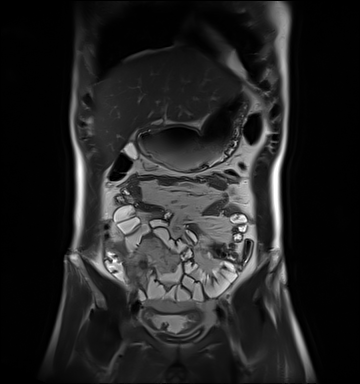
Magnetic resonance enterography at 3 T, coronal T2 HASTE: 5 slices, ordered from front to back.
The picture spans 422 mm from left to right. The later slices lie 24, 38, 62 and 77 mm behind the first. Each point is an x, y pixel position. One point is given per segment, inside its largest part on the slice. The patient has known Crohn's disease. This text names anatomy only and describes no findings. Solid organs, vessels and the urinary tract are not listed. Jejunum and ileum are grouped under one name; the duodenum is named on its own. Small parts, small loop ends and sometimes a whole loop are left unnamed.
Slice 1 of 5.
Stomach (183, 149), jejunum/ileum (233, 276), cecum (113, 262), ascending colon (105, 236), transverse colon (220, 182), descending colon (248, 247), sigmoid colon (218, 250).
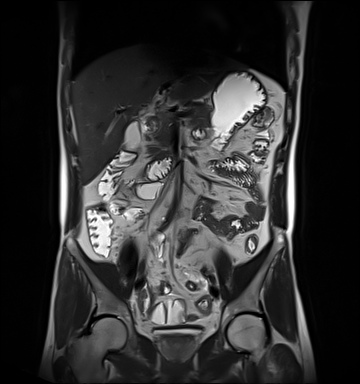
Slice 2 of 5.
Stomach (240, 95), duodenum (157, 169), jejunum/ileum (239, 164), ascending colon (100, 225), transverse colon (108, 184), descending colon (251, 243), sigmoid colon (186, 236).
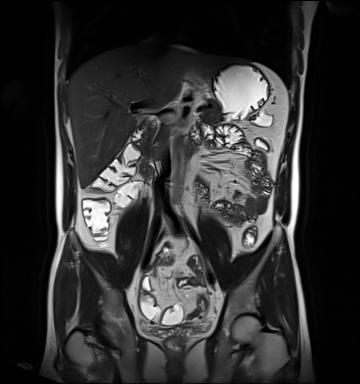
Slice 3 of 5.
Stomach (241, 89), duodenum (152, 122), jejunum/ileum (231, 140), ascending colon (96, 211), transverse colon (130, 155), descending colon (249, 237), sigmoid colon (164, 257), rectum (176, 344).
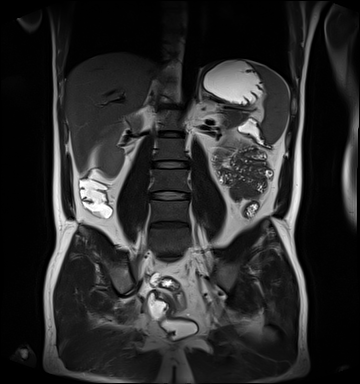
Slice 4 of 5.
Stomach (235, 81), jejunum/ileum (225, 164), ascending colon (93, 187), descending colon (250, 128), sigmoid colon (167, 282), rectum (177, 328).
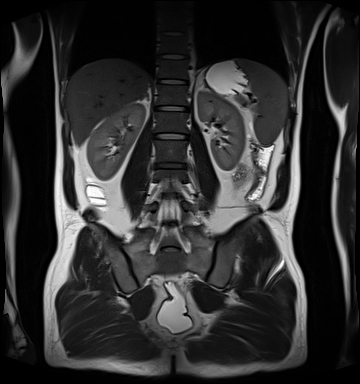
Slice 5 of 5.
Stomach (226, 78), jejunum/ileum (242, 173), ascending colon (94, 192), descending colon (261, 156), sigmoid colon (172, 289), rectum (173, 315).
Summary: stomach on slices 1, 2, 3, 4 and 5; duodenum on slices 2 and 3; jejunum/ileum on slices 1, 2, 3, 4 and 5; cecum on slice 1; ascending colon on slices 1, 2, 3, 4 and 5; transverse colon on slices 1, 2 and 3; descending colon on slices 1, 2, 3, 4 and 5; sigmoid colon on slices 1, 2, 3, 4 and 5; rectum on slices 3, 4 and 5.